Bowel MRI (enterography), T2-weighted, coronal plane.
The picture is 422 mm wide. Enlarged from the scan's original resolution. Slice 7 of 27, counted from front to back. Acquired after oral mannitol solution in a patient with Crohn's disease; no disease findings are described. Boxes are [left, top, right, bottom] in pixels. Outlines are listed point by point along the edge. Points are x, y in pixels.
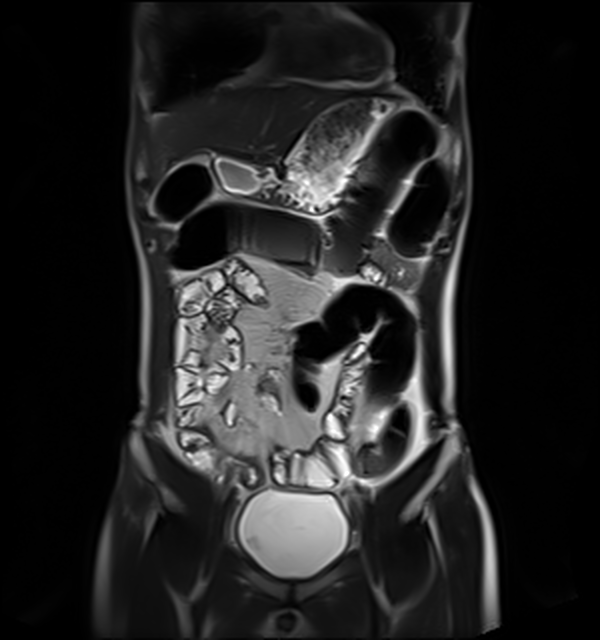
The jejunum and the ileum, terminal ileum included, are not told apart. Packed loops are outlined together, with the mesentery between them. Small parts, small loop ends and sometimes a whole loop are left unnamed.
The stomach occupies outline 358,94 395,94 407,98 407,101 399,106 365,173 343,203 312,217 277,205 232,197 220,189 210,167 214,154 223,152 275,164 316,112 336,100.
The small bowel appears in 5 parts: outline 232,256 241,258 261,278 267,290 267,307 244,303 235,314 233,325 243,336 243,359 251,362 253,367 232,373 227,385 217,395 208,395 203,400 201,419 213,432 222,452 253,456 261,464 265,481 257,489 244,489 231,481 218,483 211,473 192,467 176,443 174,427 174,284 195,278 208,268 219,268, minus the area inside outline 214,338 219,340 223,349 215,359 208,361 206,356 208,355 208,350 210,349; box [220, 400, 239, 427]; box [256, 368, 281, 413]; outline 358,338 371,342 371,361 363,372 363,383 347,408 351,421 343,438 343,453 353,473 327,491 274,485 268,473 270,450 278,444 288,450 307,450 316,441 322,433 322,416 334,395 342,367 340,360; outline 378,238 385,240 398,258 417,266 417,281 411,289 402,291 397,287 370,285 358,275.
The transverse colon is seen at outline 400,110 423,112 439,128 441,141 437,153 426,157 417,166 419,169 416,167 403,182 401,191 395,194 393,203 387,208 385,233 382,231 373,236 367,257 353,277 334,277 309,267 280,265 243,251 230,253 195,271 176,271 168,265 166,248 174,237 176,226 156,215 154,196 172,170 192,162 203,164 213,182 208,202 245,202 321,222 328,214 337,212 366,181 378,146.
The descending colon lies in 2 separate regions: outline 394,400 409,404 413,412 413,441 405,459 390,471 380,457 374,430 377,432 384,425; outline 434,154 434,158 441,158 449,164 453,174 449,211 433,238 429,253 421,257 404,257 386,239 386,218 398,207 422,162.
The sigmoid colon lies at outline 348,282 383,286 399,294 415,318 415,367 395,394 395,399 383,408 373,430 379,457 389,470 381,477 356,475 344,453 344,438 352,423 348,408 364,383 364,372 372,361 370,348 375,331 360,333 339,355 321,364 315,374 321,401 313,413 304,411 290,391 296,330 319,320 330,298.